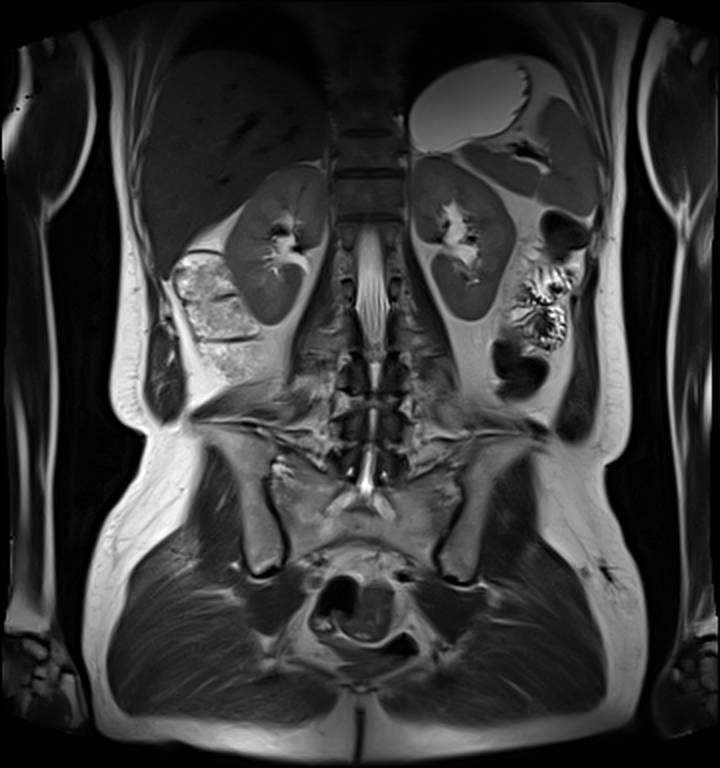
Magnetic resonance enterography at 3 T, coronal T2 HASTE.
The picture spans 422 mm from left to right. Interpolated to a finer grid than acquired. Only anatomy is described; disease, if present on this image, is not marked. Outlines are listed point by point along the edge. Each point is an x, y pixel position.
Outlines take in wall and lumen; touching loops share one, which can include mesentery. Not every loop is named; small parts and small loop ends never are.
This slice shows the stomach on the patient's left, the small bowel on the patient's left, the ascending colon on the patient's right, the descending colon on the patient's left and the rectum.
The stomach occupies outline 498,54 517,56 531,76 529,101 515,123 499,135 470,141 445,155 418,153 406,135 406,110 414,96 444,70.
The small bowel is seen at outline 528,240 537,240 549,265 565,268 573,280 571,289 561,298 565,337 551,351 544,351 542,345 546,328 541,319 531,327 516,327 508,319 508,310 524,279 520,254.
The ascending colon is seen at outline 208,236 221,238 221,253 263,332 259,373 241,387 222,383 210,369 190,333 186,314 172,293 176,258 189,250 192,242.
The descending colon lies in 2 separate regions: outline 498,340 509,340 522,356 537,354 549,362 547,381 525,401 506,401 500,395 500,386 506,380 496,373 492,361 492,346; outline 548,210 565,214 589,232 589,241 579,249 572,249 565,261 554,261 546,253 540,218.
The rectum lies at outline 336,574 351,576 362,590 378,586 393,590 395,623 389,633 375,643 364,643 351,637 349,641 362,648 379,648 407,634 417,644 417,651 409,661 359,679 336,673 338,666 358,662 326,649 326,638 316,637 308,629 308,616 318,594, excluding the area inside outline 336,622 339,622 339,629 345,635 334,635 336,633.